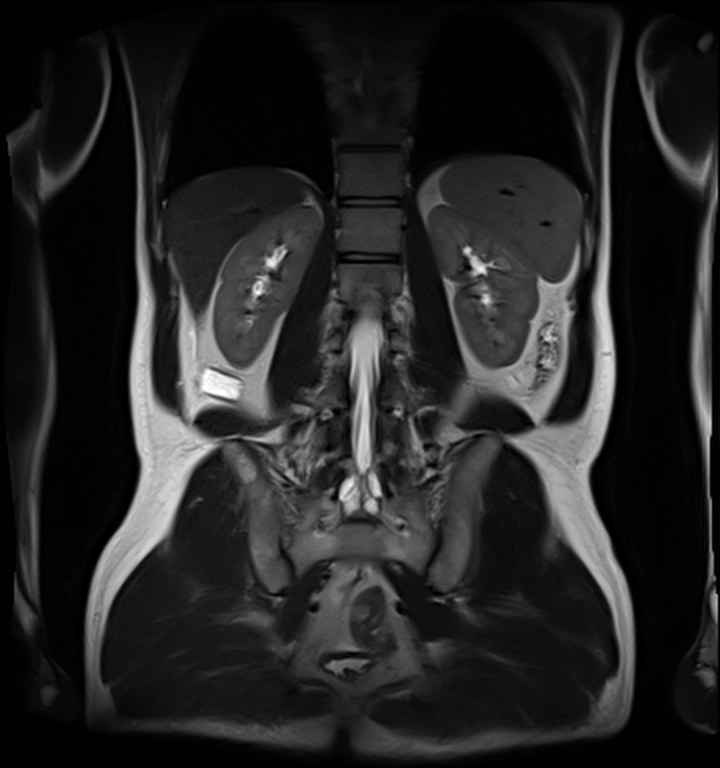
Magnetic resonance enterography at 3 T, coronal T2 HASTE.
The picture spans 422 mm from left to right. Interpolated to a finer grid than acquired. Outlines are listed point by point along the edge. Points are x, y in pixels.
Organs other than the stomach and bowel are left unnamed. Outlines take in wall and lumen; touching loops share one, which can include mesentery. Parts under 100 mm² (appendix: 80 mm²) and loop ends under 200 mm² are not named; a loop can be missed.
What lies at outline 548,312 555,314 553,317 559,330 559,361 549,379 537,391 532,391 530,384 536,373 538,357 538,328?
Descending colon.
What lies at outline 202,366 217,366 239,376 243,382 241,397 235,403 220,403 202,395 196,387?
Ascending colon.
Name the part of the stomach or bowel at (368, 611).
Rectum.
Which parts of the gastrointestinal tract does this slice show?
This slice shows the ascending colon on the patient's right, the descending colon on the patient's left and the rectum.